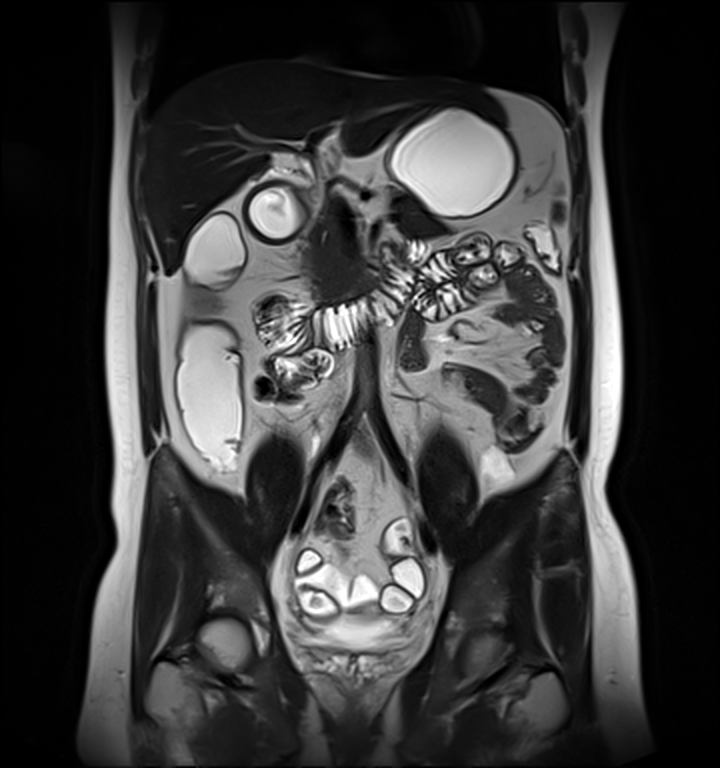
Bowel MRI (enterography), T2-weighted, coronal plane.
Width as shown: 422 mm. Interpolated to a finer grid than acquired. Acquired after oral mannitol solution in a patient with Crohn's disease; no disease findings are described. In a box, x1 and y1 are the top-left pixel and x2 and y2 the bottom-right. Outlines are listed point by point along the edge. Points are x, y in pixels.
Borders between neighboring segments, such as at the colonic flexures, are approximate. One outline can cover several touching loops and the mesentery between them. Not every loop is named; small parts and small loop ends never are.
The slice passes through the stomach on both sides, the duodenum on both sides, the small intestine on both sides, the ascending colon on the right side, the descending colon on the left side and the sigmoid colon.
{"stomach": "box x1=242 y1=178 x2=311 y2=245; box x1=384 y1=104 x2=519 y2=219", "duodenum": "outline 402,240 429,242 431,251 415,270 411,295 395,325 374,327 359,347 339,355 316,347 310,331 314,308 355,298 375,288 382,265 380,246", "small intestine": "box x1=250 y1=292 x2=335 y2=405; outline 400,516 413,524 427,582 423,597 411,609 379,615 342,609 333,617 314,619 298,607 292,580 302,546 315,546 324,562 348,578 365,574 383,586 390,581 390,572 378,542 384,526; outline 474,230 489,234 494,242 513,242 523,250 527,261 551,286 563,320 563,363 555,370 557,381 549,397 539,404 545,417 519,439 508,439 502,426 512,415 512,408 524,403 526,394 514,390 527,384 536,373 528,365 526,354 540,343 540,336 528,335 519,327 508,327 492,317 494,308 510,299 501,283 486,291 475,307 423,326 421,349 427,356 423,369 410,369 400,347 400,330 408,315 416,270 428,259 432,248 445,248; box x1=480 y1=442 x2=513 y2=479", "ascending colon": "box x1=172 y1=210 x2=247 y2=457", "descending colon": "outline 532,216 549,220 555,232 563,270 561,275 554,275 540,263 530,242 520,231 524,220", "sigmoid colon": "box x1=314 y1=476 x2=355 y2=539; outline 446,358 451,358 454,364 489,372 507,388 507,399 513,405 501,427 494,423 494,416 483,405 472,403 468,394 446,377; outline 496,432 503,434 508,440 519,440 523,436 521,441 525,444 525,447 513,453 500,451 498,442 494,439"}